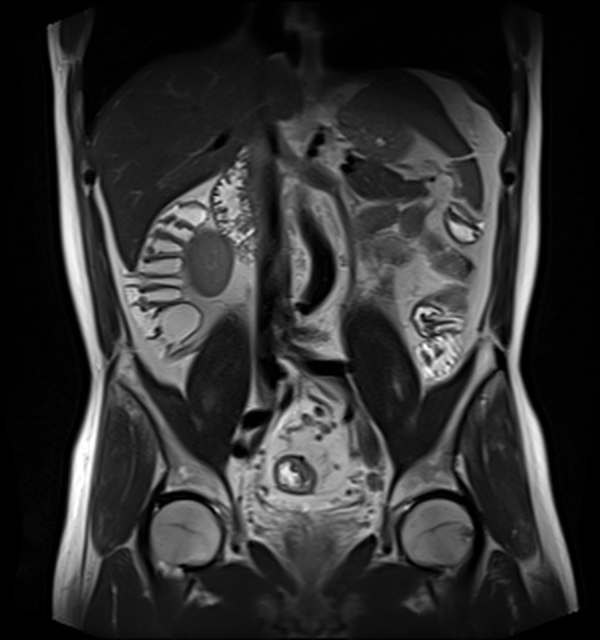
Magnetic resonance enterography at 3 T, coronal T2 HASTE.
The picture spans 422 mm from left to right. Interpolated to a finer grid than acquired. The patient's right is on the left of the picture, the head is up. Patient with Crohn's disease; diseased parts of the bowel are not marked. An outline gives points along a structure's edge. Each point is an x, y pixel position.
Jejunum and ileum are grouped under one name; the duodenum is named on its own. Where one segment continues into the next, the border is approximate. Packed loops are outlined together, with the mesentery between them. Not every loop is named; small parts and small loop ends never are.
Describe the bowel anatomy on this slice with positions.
The stomach occupies outline 344,116 385,116 405,124 411,132 407,153 391,163 382,163 364,153 342,135 338,120.
Duodenum: outline 240,148 249,150 247,197 253,206 257,224 257,249 253,263 246,263 236,255 230,240 218,231 212,217 210,190 234,161.
The jejunum/ileum lies in 3 separate regions: outline 416,204 423,206 425,227 430,232 450,248 471,258 477,268 471,281 452,281 438,273 430,265 426,250 417,239 405,242 409,252 407,261 396,265 380,259 376,255 376,246 384,238 400,235 395,225 378,229 369,237 358,237 354,231 354,220 368,206 393,206 396,210 405,210; outline 434,334 457,334 461,338 461,359 447,379 426,379 420,356 416,353 416,348; outline 454,284 463,284 467,290 467,307 463,311 450,311 443,303 434,301 434,296 440,290.
The appendix is seen at outline 198,340 203,340 205,343 203,345 200,345 195,351 190,351 185,355 180,355 175,361 168,361 168,358 172,354 175,354 180,348 183,348 184,346 191,346 194,342 197,342.
Cecum: outline 168,300 195,304 203,316 203,325 189,341 162,361 150,353 146,332 154,325 156,308.
Ascending colon: outline 188,198 211,200 211,213 195,228 191,241 183,246 183,265 177,280 183,293 155,308 153,325 147,328 144,339 128,311 120,276 134,273 146,236 158,218.
The descending colon lies in 2 separate regions: outline 422,298 429,298 446,316 465,316 463,333 434,333 427,337 418,337 412,329 410,314; outline 450,202 461,204 476,220 483,222 483,233 475,243 460,245 446,233 442,214.
Sigmoid colon: outline 284,454 299,454 313,466 317,474 313,493 296,495 284,493 276,487 272,468 274,462.